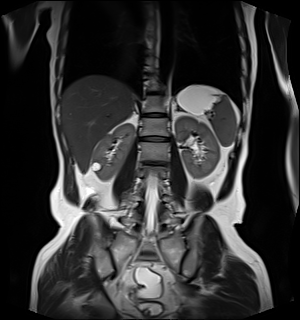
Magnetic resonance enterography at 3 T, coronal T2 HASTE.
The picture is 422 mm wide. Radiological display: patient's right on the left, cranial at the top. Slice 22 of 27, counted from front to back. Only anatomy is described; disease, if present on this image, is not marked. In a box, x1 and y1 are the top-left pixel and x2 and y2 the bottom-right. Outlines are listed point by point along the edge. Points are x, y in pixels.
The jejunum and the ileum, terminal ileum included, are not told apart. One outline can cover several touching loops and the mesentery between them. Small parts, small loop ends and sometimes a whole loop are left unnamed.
Seen on this image: the stomach on the left side, the sigmoid colon and the rectum.
The stomach lies at box x1=175 y1=83 x2=221 y2=116.
The sigmoid colon lies at box x1=133 y1=266 x2=162 y2=285.
Rectum: box x1=128 y1=281 x2=164 y2=317.